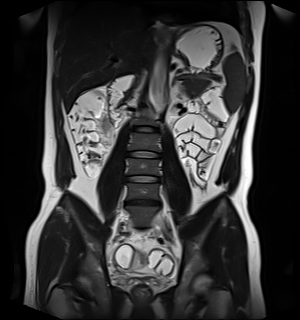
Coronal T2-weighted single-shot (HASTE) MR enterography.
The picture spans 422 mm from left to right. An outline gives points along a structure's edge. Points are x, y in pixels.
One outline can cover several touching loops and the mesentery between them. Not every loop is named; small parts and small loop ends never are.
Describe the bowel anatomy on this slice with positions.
The stomach lies at outline 200,24 208,24 218,29 223,40 223,54 219,62 209,70 198,74 192,74 188,71 183,61 174,54 173,43 183,31.
The duodenum is seen at outline 128,74 133,74 134,79 130,88 125,93 120,107 117,110 119,113 121,113 120,115 122,120 119,126 115,128 108,117 107,86 114,78.
The small intestine (jejunum and ileum) lies at outline 189,100 196,101 199,104 200,114 204,116 208,115 219,123 218,127 216,128 215,136 221,139 222,143 215,154 215,161 204,189 201,188 193,180 190,176 190,169 180,162 175,151 173,127 179,118 188,112 186,103.
Ascending colon: outline 99,86 104,86 106,88 106,101 101,116 94,119 95,130 99,135 100,143 107,149 107,151 104,155 102,163 98,168 97,176 90,178 84,172 83,166 78,159 75,144 68,125 67,113 76,97 80,96 88,89.
The descending colon is seen at outline 214,86 220,87 225,106 230,115 226,124 225,132 221,138 216,136 217,128 219,127 220,123 219,121 205,113 204,105 200,99 200,96 204,91.
The sigmoid colon lies at outline 124,243 128,243 147,254 153,248 162,249 174,262 172,273 167,276 160,275 146,265 139,269 121,268 114,261 113,254 115,249.
The rectum is seen at outline 140,283 143,283 150,288 150,295 145,297 136,297 131,294 131,287.